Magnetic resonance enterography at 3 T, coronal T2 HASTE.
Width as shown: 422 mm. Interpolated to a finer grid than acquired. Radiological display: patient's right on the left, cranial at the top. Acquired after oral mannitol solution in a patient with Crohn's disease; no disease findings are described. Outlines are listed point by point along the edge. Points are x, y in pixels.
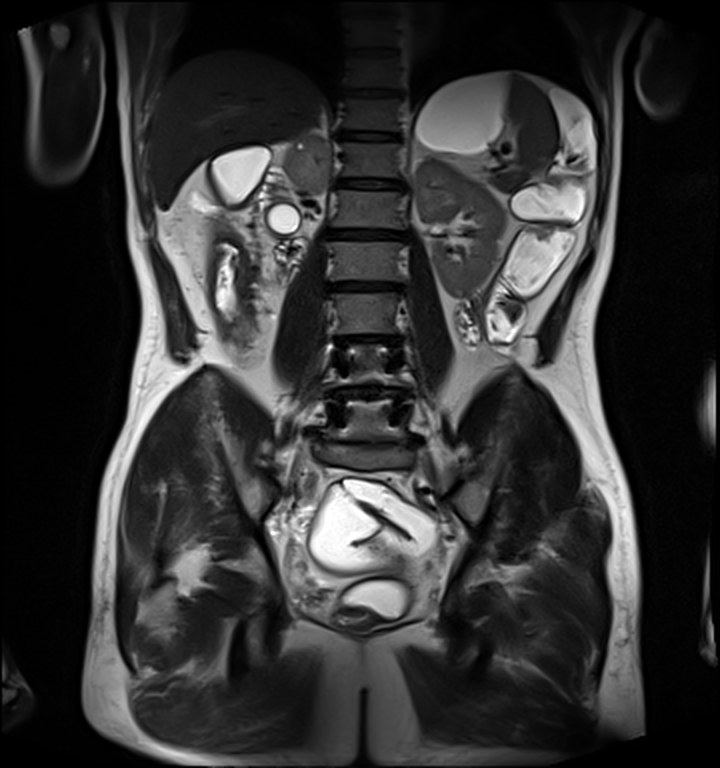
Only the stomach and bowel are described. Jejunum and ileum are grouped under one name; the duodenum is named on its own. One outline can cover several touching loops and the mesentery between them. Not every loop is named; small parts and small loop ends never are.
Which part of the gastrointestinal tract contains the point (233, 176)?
Ascending colon.
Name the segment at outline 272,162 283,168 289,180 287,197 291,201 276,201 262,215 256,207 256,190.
Duodenum.
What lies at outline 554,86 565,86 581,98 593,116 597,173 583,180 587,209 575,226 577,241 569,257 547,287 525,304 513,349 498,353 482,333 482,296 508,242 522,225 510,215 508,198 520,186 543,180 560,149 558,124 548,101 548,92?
Descending colon.
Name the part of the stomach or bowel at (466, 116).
Stomach.
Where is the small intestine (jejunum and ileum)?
Outline 466,298 481,300 481,341 473,349 468,349 460,341 454,323 456,308.
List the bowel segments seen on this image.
The slice passes through the stomach on the patient's left, the duodenum on the patient's right, the small intestine (jejunum and ileum) on the patient's left, the ascending colon on the patient's right, the transverse colon on the patient's right, the descending colon on the patient's left, the sigmoid colon and the rectum.